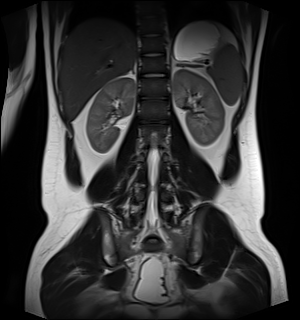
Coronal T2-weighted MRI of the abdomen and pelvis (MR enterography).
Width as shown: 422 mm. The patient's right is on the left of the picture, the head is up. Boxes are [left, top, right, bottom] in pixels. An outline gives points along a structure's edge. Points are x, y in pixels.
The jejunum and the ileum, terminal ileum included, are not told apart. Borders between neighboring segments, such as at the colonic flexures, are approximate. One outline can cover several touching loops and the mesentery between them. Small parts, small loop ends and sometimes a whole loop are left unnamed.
Seen on this image: the stomach to the left of the midline and the rectum.
{"stomach": "box [172, 19, 221, 62]", "rectum": "box [133, 256, 171, 306]"}